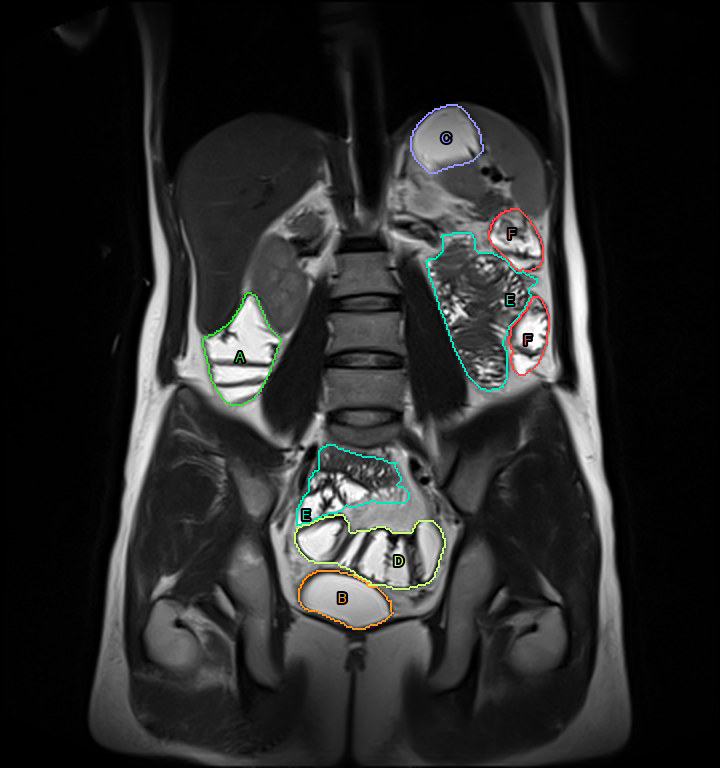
Coronal T2-weighted single-shot (HASTE) MR enterography, with lettered outlines.
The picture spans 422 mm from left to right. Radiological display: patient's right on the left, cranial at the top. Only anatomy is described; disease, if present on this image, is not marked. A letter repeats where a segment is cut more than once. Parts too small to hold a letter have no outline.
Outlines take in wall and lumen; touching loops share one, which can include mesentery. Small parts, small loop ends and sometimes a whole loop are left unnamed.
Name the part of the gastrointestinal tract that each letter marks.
A: ascending colon
B: rectum
C: stomach
D: sigmoid colon
E: jejunum/ileum
F: descending colon